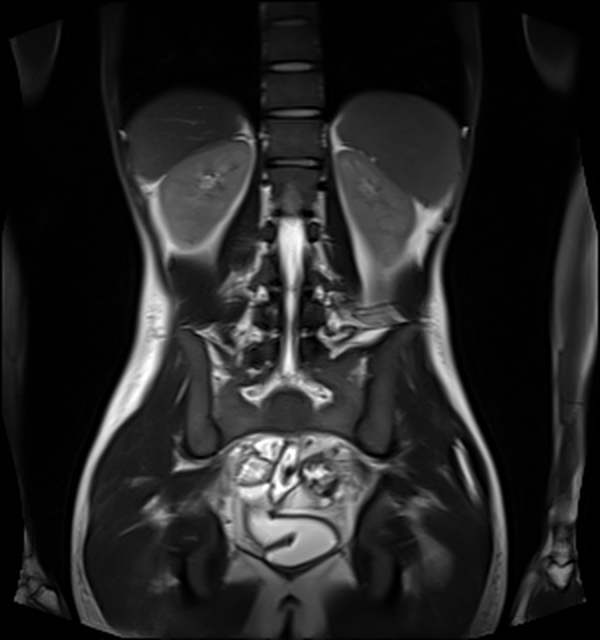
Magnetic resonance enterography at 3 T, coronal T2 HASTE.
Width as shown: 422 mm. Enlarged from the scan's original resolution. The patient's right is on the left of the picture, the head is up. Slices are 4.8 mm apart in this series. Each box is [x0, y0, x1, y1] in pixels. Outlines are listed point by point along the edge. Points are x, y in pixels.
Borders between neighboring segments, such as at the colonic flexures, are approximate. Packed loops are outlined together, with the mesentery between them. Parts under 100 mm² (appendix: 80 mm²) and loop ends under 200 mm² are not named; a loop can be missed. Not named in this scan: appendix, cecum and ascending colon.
This slice shows the small intestine (jejunum and ileum), the sigmoid colon and the rectum.
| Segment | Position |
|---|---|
| small intestine (jejunum and ileum) | outline 266,436 279,436 297,446 297,463 287,471 310,488 329,494 329,505 305,513 278,513 272,507 273,495 246,499 234,489 228,471 232,450 236,446 249,448 |
| sigmoid colon | outline 316,452 329,458 339,472 339,485 333,497 325,491 310,487 298,475 298,466 302,460 |
| rectum | box [242, 506, 341, 569] |